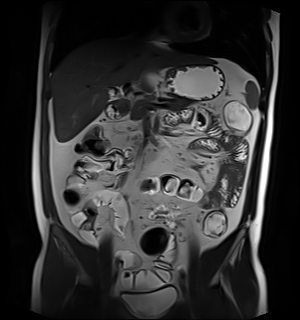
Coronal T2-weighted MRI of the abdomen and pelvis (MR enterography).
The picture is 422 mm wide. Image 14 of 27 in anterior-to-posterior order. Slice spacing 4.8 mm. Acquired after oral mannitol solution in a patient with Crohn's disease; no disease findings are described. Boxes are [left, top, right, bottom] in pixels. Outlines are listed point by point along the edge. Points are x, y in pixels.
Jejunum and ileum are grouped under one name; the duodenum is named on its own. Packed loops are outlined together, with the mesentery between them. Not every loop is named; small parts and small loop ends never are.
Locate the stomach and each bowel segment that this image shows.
The slice passes through the stomach on both sides of the midline, the duodenum, the small intestine on both sides of the midline, the cecum on the patient's right, the ascending colon on the patient's right, the transverse colon on the patient's right, the descending colon on the patient's left and the sigmoid colon.
The stomach lies in 2 separate regions: box [105, 99, 129, 119]; box [165, 64, 224, 101].
The duodenum lies at box [162, 111, 180, 126].
The small intestine lies in 4 separate regions: outline 112,148 131,150 131,165 127,171 122,186 119,189 120,193 127,202 129,217 124,229 124,234 121,236 113,227 113,210 107,205 99,206 96,209 97,215 93,224 93,228 97,236 97,245 91,245 79,235 79,229 72,223 71,216 80,211 86,202 96,197 107,186 111,185 115,181 115,176 106,170 101,170 97,173 94,179 87,179 80,188 71,189 65,189 66,179 72,173 74,163 78,159 86,154 100,156 104,153 105,150; outline 171,233 174,235 176,244 176,256 171,264 170,270 171,279 159,287 149,290 138,290 134,288 128,289 122,286 120,282 122,267 120,260 116,255 116,252 118,250 128,250 137,254 141,259 141,263 133,269 135,271 140,269 150,269 153,266 153,261 165,250 168,242 168,236; outline 172,203 175,203 181,209 181,212 170,220 175,223 174,228 168,227 162,219 152,220 148,217 148,213 151,209 161,204 163,204 167,208 170,208; outline 188,107 192,107 196,110 204,108 212,112 217,115 219,123 224,130 230,134 241,137 248,143 248,156 242,189 238,200 233,207 222,206 204,209 198,203 203,199 205,192 209,191 216,183 220,161 227,155 223,151 211,152 202,148 189,148 189,144 192,141 205,137 206,134 196,129 190,124 182,122 179,123 181,121 180,111.
The cecum occupies box [63, 190, 79, 206].
The ascending colon occupies outline 98,137 102,139 106,144 102,154 97,155 89,152 77,153 74,150 74,146 76,143 87,142.
Transverse colon: outline 95,126 100,126 103,129 105,137 108,140 111,140 109,143 106,143 103,140 103,138 99,136 87,141 82,141 86,132.
The descending colon occupies box [223, 100, 252, 136].
Sigmoid colon, 3 separate parts: box [140, 227, 167, 255]; box [141, 173, 204, 202]; box [202, 208, 227, 237].